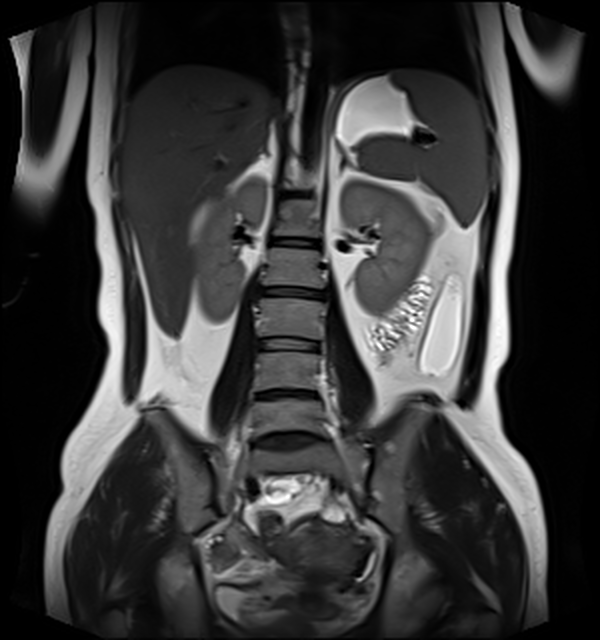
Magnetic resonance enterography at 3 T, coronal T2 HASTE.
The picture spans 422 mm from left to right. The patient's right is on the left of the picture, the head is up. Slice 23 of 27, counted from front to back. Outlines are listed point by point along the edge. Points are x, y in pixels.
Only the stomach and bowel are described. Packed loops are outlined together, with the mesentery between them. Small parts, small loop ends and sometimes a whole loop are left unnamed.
Stomach and bowel:
- Stomach: outline 376,74 387,74 396,86 407,90 411,109 419,123 407,137 370,135 351,151 346,151 334,137 338,104 348,88
- Small bowel: outline 234,518 245,524 247,531 269,552 269,559 273,558 279,564 263,579 256,577 237,584 240,588 251,588 257,594 255,599 237,600 243,620 241,625 224,617 212,601 212,586 216,582 229,582 230,578 212,577 208,569 210,546 224,539 224,532; outline 268,478 274,482 295,480 299,484 299,491 287,503 260,505 258,498 264,493 262,484; outline 420,276 427,276 433,286 423,323 417,333 404,339 382,361 366,347 366,328 391,314
- Descending colon: outline 448,274 457,274 463,284 465,329 453,369 445,377 434,379 418,371 416,358 432,304
- Sigmoid colon: outline 260,510 279,512 285,518 283,529 275,537 264,537 256,527 254,514